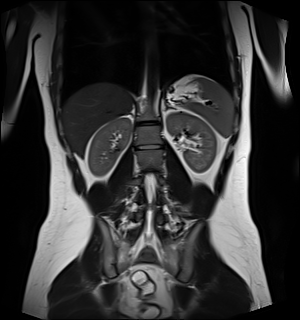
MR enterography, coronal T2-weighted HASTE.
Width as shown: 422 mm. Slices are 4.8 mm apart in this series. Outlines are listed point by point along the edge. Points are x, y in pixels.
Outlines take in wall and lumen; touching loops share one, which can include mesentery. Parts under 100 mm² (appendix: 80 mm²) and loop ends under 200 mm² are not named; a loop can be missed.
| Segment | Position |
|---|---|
| stomach | outline 186,74 194,75 195,80 199,86 198,92 195,97 187,102 170,104 165,98 168,87 173,81 |
| sigmoid colon | outline 139,269 146,272 150,277 142,282 132,283 130,281 130,276 133,272 |
| rectum | outline 149,278 155,283 156,290 154,292 154,296 146,301 157,304 161,308 161,313 155,319 140,319 138,316 139,305 143,301 137,297 138,290 133,284 142,283 |